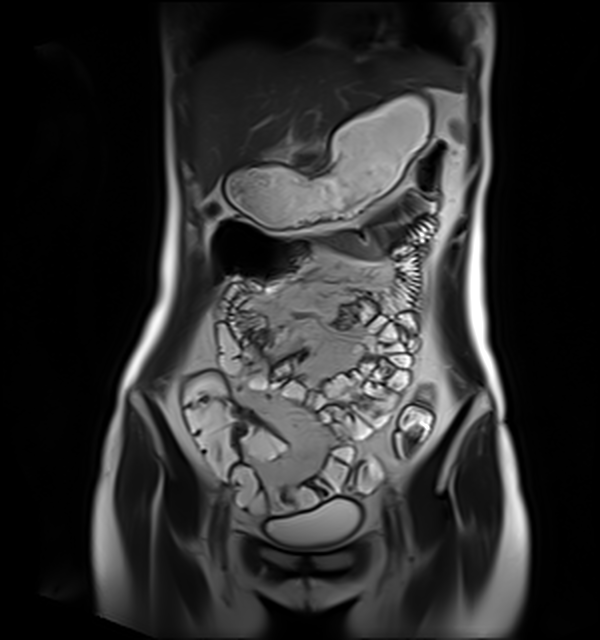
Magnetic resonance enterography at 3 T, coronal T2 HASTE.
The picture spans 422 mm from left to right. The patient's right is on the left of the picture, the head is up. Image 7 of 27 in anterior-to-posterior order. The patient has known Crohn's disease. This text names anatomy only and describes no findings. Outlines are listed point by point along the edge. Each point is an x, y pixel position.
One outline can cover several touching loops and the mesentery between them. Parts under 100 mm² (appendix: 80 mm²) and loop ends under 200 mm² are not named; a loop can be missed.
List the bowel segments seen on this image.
The slice passes through the stomach on both sides, the small intestine on both sides, the cecum on the right side, the ascending colon on the right side, the transverse colon on both sides and the sigmoid colon on the left side.
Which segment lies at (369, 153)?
Stomach.
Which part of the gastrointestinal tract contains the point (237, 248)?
Transverse colon.
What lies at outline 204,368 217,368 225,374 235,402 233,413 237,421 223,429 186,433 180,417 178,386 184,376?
Ascending colon.
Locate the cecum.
Outline 224,428 231,428 233,445 237,450 237,461 229,474 229,485 214,475 206,458 194,447 188,435 190,432 209,432.
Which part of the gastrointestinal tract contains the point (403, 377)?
Small intestine.